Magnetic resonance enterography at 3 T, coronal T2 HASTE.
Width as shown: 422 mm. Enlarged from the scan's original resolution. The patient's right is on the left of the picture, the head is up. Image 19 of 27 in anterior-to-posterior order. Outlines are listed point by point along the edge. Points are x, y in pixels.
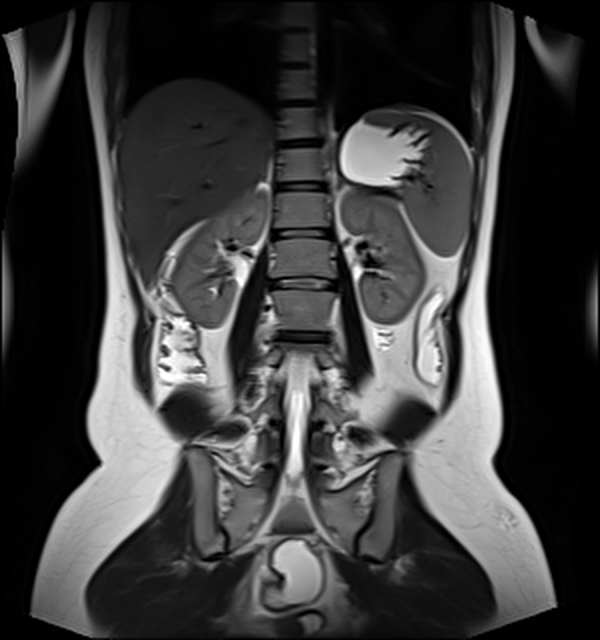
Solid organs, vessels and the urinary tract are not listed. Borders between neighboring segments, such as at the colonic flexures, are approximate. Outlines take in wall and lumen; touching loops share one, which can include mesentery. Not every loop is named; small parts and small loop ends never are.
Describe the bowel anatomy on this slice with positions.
The stomach occupies outline (358, 118) (367, 118) (384, 126) (399, 126) (406, 122) (425, 124) (431, 130) (431, 145) (421, 169) (406, 177) (399, 187) (366, 187) (342, 179) (336, 169) (338, 140).
The small bowel occupies outline (378, 326) (385, 328) (388, 332) (393, 334) (393, 337) (395, 338) (393, 347) (390, 347) (389, 349) (380, 349) (374, 343) (372, 332) (374, 331) (374, 328) (377, 328).
The ascending colon occupies outline (160, 284) (199, 328) (199, 353) (205, 360) (205, 371) (211, 376) (201, 385) (164, 385) (159, 379) (154, 379) (154, 366) (158, 365) (156, 358) (160, 353).
The descending colon is seen at outline (434, 290) (443, 292) (443, 303) (437, 312) (443, 365) (439, 383) (430, 385) (420, 381) (414, 373) (414, 322) (422, 302).
The sigmoid colon lies at outline (284, 538) (307, 540) (319, 557) (291, 571) (274, 571) (268, 567) (268, 554) (270, 548).
The rectum lies in 2 separate regions: outline (318, 558) (325, 566) (325, 589) (317, 601) (281, 613) (272, 613) (262, 607) (262, 586) (276, 579) (270, 568) (274, 572) (291, 572); outline (308, 608) (315, 608) (325, 616) (325, 627) (311, 639) (286, 637) (280, 629) (282, 620).